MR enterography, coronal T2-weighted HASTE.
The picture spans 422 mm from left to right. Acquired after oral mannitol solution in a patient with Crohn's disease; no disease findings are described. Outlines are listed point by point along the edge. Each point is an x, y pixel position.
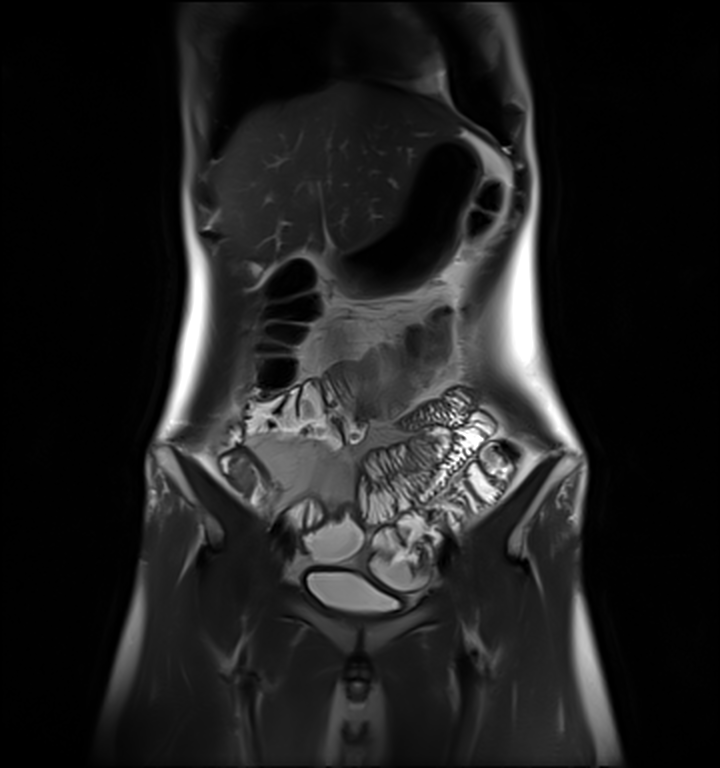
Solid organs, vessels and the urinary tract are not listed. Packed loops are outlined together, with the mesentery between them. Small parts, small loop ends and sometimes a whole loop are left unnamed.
The slice passes through the stomach, the small intestine (jejunum and ileum) on both sides of the midline, the transverse colon on both sides of the midline, the descending colon and the sigmoid colon.
{"stomach": "outline 454,136 475,146 481,158 481,173 459,214 457,243 451,259 419,285 383,295 372,295 344,279 336,267 338,258 383,236 400,221 420,158 432,144", "small intestine (jejunum and ileum)": "outline 232,418 239,420 239,427 247,434 245,445 265,464 279,486 277,499 259,511 228,485 216,467 216,450 224,426; outline 454,384 469,384 473,388 477,403 497,420 497,431 451,478 451,489 437,501 422,503 421,513 410,511 379,529 368,529 365,545 347,561 318,565 308,559 300,551 298,540 278,523 278,512 302,496 319,498 330,512 342,502 351,502 356,470 364,454 378,446 407,440 412,434 398,429 396,420", "transverse colon": "outline 292,258 313,264 313,291 321,300 321,315 307,324 307,335 293,348 297,371 290,388 321,378 340,362 359,360 370,348 379,348 380,342 393,348 410,324 421,324 420,318 440,306 451,306 453,310 449,367 434,369 435,379 419,390 403,413 389,421 370,419 367,437 359,445 344,445 334,451 301,433 252,435 244,431 244,406 258,395 256,378 250,377 258,321 256,294 266,278; outline 490,180 503,184 503,207 493,214 495,219 491,229 484,231 479,239 470,241 466,218 474,209 482,186", "descending colon": "outline 502,436 521,448 517,475 493,505 470,513 461,531 452,535 437,555 428,551 423,539 403,527 388,525 410,512 421,514 422,504 445,496 464,473 464,466 478,455 480,446", "sigmoid colon": "outline 382,526 403,528 423,540 433,556 435,577 419,593 390,591 378,585 366,567 366,550 374,532"}